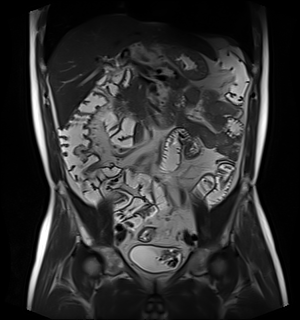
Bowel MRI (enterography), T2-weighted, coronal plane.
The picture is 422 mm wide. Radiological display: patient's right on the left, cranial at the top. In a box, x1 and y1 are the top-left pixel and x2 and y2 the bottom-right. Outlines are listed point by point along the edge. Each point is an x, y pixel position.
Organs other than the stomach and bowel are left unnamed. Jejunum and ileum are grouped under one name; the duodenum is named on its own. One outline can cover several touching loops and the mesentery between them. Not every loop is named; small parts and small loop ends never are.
This slice shows the stomach, the duodenum on both sides of the midline, the small intestine (jejunum and ileum) on both sides of the midline, the cecum to the right of the midline, the ascending colon to the right of the midline, the descending colon to the left of the midline and the sigmoid colon.
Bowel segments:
- Stomach: box x1=162 y1=48 x2=208 y2=80
- Duodenum: outline 118,94 121,95 122,105 125,110 131,113 134,117 131,115 125,115 120,119 118,118 115,110 115,98; box x1=120 y1=68 x2=132 y2=88; outline 171,89 182,90 182,95 184,98 184,103 179,108 174,121 167,128 163,129 147,129 143,127 141,123 142,120 163,111 166,103 170,98 169,95
- Small intestine (jejunum and ileum): outline 109,163 112,167 114,164 121,168 127,167 136,173 146,174 159,181 165,190 168,205 160,209 153,216 146,218 137,227 132,229 122,222 118,222 114,219 111,199 103,198 96,204 89,202 84,197 82,190 76,181 83,180 86,171 91,171 96,167 106,166, minus the area inside outline 123,185 125,185 133,190 136,190 137,195 134,195 131,192 123,188 122,187; outline 91,145 91,146 89,149 91,150 92,152 91,155 88,156 87,158 85,159 80,158 78,155 79,149 82,147 89,149; box x1=102 y1=110 x2=142 y2=147; outline 191,87 196,87 199,90 199,99 194,106 186,106 183,109 183,113 189,120 202,123 213,132 216,131 202,115 202,97 207,90 216,92 218,94 219,100 242,109 242,114 239,120 243,124 243,133 240,142 232,144 233,146 235,144 240,144 241,152 235,161 230,157 223,156 214,148 207,148 201,141 200,152 196,157 187,159 182,152 178,167 171,172 165,173 159,168 165,139 169,132 176,126 175,124 171,125 175,121 180,108 185,103 183,94; box x1=191 y1=163 x2=235 y2=204
- Cecum: outline 93,153 98,154 100,156 100,161 93,169 84,172 83,179 74,180 69,174 64,161 71,159 77,155 80,159 85,160 88,157 91,156
- Ascending colon: outline 120,72 122,72 123,74 117,88 117,94 114,97 108,98 108,102 98,108 88,125 90,129 88,137 91,140 89,148 82,146 78,149 76,155 63,160 58,129 62,129 67,125 72,114 85,96 87,96 94,89 99,88 109,78 111,74 114,76
- Descending colon: outline 221,157 227,157 233,160 236,163 237,169 236,170 236,167 230,162 222,162 218,165 216,160; outline 232,53 238,56 244,62 250,77 250,82 243,98 243,103 240,107 232,104 226,99 225,93 229,90 232,82 232,75 228,70 222,69 219,64 223,58
- Sigmoid colon: box x1=137 y1=226 x2=155 y2=242